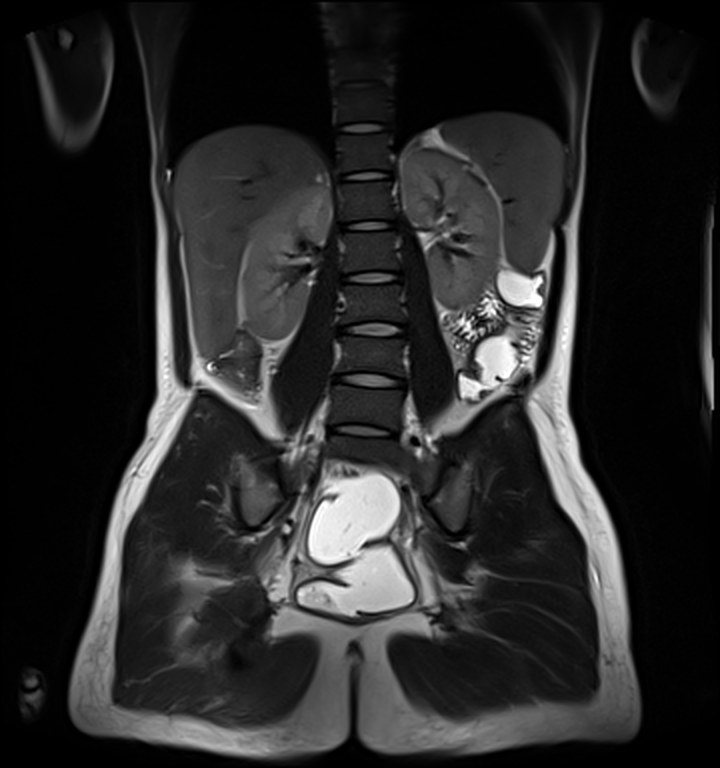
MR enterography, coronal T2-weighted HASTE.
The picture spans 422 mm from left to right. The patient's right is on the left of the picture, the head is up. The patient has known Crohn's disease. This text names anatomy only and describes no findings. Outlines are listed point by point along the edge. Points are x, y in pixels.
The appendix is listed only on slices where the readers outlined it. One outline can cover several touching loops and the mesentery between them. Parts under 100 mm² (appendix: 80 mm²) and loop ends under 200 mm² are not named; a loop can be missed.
Seen on this image: the stomach on the left side, the jejunum/ileum on the left side, the ascending colon on the right side, the descending colon on the left side, the sigmoid colon and the rectum.
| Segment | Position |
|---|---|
| stomach | outline (432, 126) (437, 126) (443, 137) (465, 152) (469, 159) (464, 161) (441, 149) (422, 145) (422, 134) |
| jejunum/ileum | outline (484, 290) (493, 290) (503, 304) (503, 319) (497, 329) (482, 335) (467, 351) (458, 353) (444, 327) (444, 314) (471, 308) |
| ascending colon | outline (236, 328) (245, 328) (261, 346) (259, 367) (265, 376) (265, 385) (261, 390) (263, 399) (257, 405) (238, 401) (222, 385) (221, 379) (204, 369) (208, 360) (230, 347) |
| descending colon | outline (500, 266) (511, 266) (520, 272) (541, 270) (545, 274) (545, 301) (539, 317) (529, 324) (529, 335) (521, 346) (521, 359) (513, 375) (479, 403) (470, 405) (456, 395) (456, 372) (466, 365) (472, 346) (497, 330) (504, 319) (506, 310) (494, 289) (494, 276) |
| sigmoid colon | outline (362, 472) (381, 472) (395, 482) (401, 496) (401, 515) (393, 533) (360, 541) (328, 539) (308, 529) (310, 514) (326, 480) |
| rectum | outline (306, 530) (328, 540) (391, 538) (403, 552) (417, 582) (417, 601) (403, 611) (357, 619) (336, 619) (300, 609) (292, 597) (294, 588) (308, 578) (326, 575) (323, 567) (306, 557) |